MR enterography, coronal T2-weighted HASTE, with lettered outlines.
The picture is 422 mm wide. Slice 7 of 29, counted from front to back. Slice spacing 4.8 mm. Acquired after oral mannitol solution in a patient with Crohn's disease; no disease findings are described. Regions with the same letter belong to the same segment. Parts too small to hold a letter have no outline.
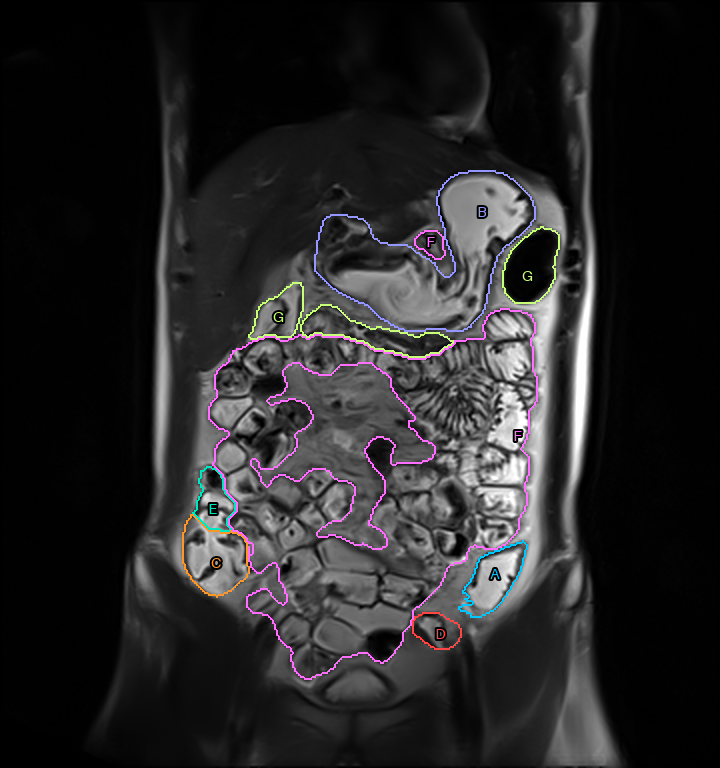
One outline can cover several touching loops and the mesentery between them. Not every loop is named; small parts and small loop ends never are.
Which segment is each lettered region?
A: descending colon
B: stomach
C: cecum
D: sigmoid colon
E: ascending colon
F: small intestine (jejunum and ileum)
G: transverse colon